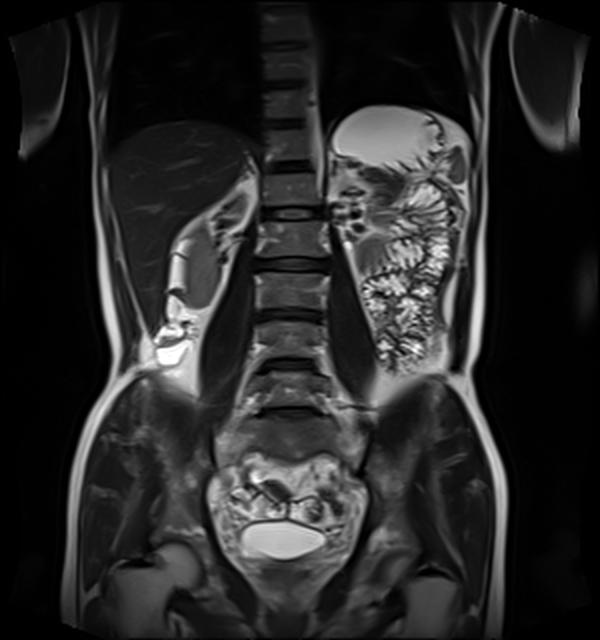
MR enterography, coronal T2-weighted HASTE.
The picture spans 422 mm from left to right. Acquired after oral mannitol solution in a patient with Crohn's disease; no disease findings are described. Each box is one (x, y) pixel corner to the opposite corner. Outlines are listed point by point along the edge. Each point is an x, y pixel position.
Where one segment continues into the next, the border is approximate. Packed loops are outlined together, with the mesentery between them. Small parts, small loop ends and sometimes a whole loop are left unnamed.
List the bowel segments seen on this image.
The slice passes through the stomach to the left of the midline, the small intestine on both sides of the midline, the ascending colon to the right of the midline, the descending colon to the left of the midline and the sigmoid colon.
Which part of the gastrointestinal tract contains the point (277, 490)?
Sigmoid colon.
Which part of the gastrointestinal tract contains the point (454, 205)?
Descending colon.
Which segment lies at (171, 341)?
Ascending colon.
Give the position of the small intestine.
Outline 250,470 259,472 263,480 261,489 276,502 289,504 290,500 315,496 321,509 319,515 311,520 313,525 300,525 291,521 248,521 232,511 228,503 230,490 234,484 241,484; box (360, 184) to (449, 373).